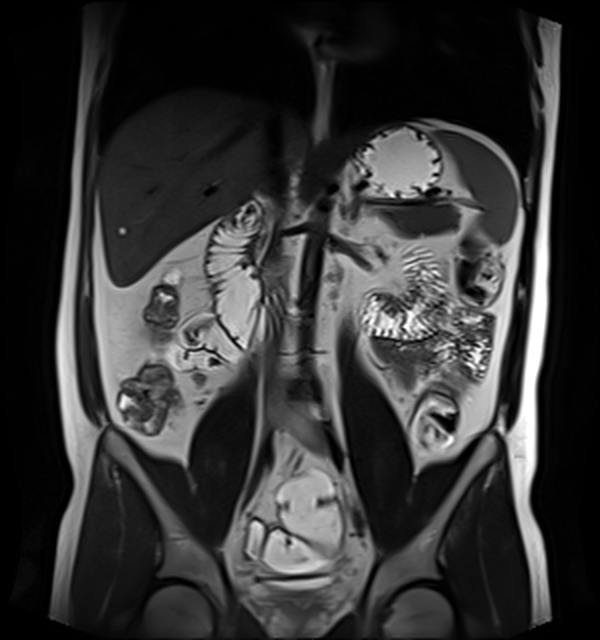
MR enterography, coronal T2-weighted HASTE.
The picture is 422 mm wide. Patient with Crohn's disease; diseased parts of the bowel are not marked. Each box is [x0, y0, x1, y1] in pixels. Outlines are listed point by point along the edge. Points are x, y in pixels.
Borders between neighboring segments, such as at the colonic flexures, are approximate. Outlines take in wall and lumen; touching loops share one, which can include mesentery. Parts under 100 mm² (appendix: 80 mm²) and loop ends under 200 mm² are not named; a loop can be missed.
Stomach: box [352, 124, 443, 201].
The duodenum is seen at box [202, 198, 293, 353].
The jejunum/ileum lies in 3 separate regions: outline 200,312 213,312 243,354 237,363 222,363 206,369 205,381 201,385 192,379 191,373 176,371 170,365 172,348 182,322; outline 252,516 261,518 270,526 279,526 290,536 321,550 325,554 325,565 311,573 288,575 268,569 261,561 248,559 242,548 246,524; outline 406,248 429,250 445,274 449,295 470,308 493,316 493,343 483,379 474,381 467,367 454,363 408,391 396,381 391,371 380,369 374,363 370,338 360,325 360,308 368,290 399,296 406,289 406,278 402,273 402,252.
Cecum: box [116, 392, 167, 435].
The ascending colon is seen at outline 170,268 179,268 183,274 179,286 181,321 175,330 169,358 181,401 166,407 149,395 130,395 118,390 124,378 133,376 144,362 153,360 158,353 150,330 142,321 142,308 148,301 152,286.
The descending colon appears in 2 parts: outline 454,364 467,368 473,378 459,398 459,417 449,413 442,415 437,411 414,411 416,398 428,382; box [456, 238, 505, 309].
The sigmoid colon lies in 2 separate regions: box [274, 468, 345, 549]; box [408, 412, 459, 451].